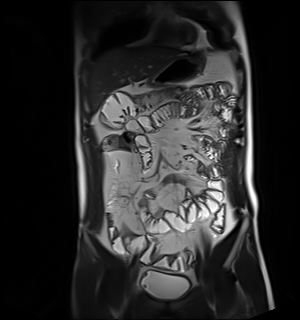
Magnetic resonance enterography at 3 T, coronal T2 HASTE.
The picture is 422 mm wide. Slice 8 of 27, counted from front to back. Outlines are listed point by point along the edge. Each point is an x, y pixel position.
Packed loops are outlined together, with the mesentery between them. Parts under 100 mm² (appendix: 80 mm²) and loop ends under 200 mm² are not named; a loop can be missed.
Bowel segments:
- Stomach: outline (196, 52) (203, 54) (206, 59) (205, 67) (198, 76) (184, 81) (164, 81) (159, 86) (148, 85) (148, 80) (155, 78) (175, 61)
- Small intestine: outline (223, 80) (231, 83) (236, 99) (234, 107) (231, 110) (232, 123) (227, 131) (227, 144) (223, 152) (221, 153) (219, 161) (215, 162) (212, 159) (208, 158) (201, 149) (200, 144) (191, 138) (194, 134) (202, 134) (210, 136) (215, 143) (220, 139) (218, 130) (223, 122) (212, 112) (212, 105) (218, 99) (204, 99) (201, 101) (204, 103) (205, 106) (197, 115) (187, 118) (166, 119) (163, 127) (160, 128) (157, 132) (145, 133) (150, 142) (150, 150) (152, 153) (152, 162) (149, 170) (145, 174) (141, 171) (142, 160) (140, 155) (133, 149) (129, 152) (123, 150) (102, 150) (100, 145) (102, 139) (111, 133) (120, 135) (125, 132) (125, 124) (129, 120) (132, 119) (136, 121) (138, 117) (149, 115) (152, 111) (161, 105) (176, 101) (183, 94) (184, 90) (188, 89) (193, 85) (202, 85) (205, 83); outline (107, 212) (111, 213) (113, 224) (119, 232) (121, 230) (122, 224) (125, 223) (128, 229) (133, 233) (144, 236) (148, 240) (146, 250) (128, 255) (117, 253) (107, 239) (107, 221) (105, 217) (105, 213); outline (186, 154) (192, 154) (206, 167) (210, 164) (217, 164) (221, 167) (223, 175) (220, 179) (224, 184) (224, 197) (218, 202) (220, 205) (214, 212) (210, 213) (203, 219) (197, 217) (189, 229) (184, 232) (178, 231) (171, 226) (169, 231) (164, 233) (148, 233) (140, 221) (141, 209) (137, 205) (138, 201) (144, 197) (144, 191) (152, 189) (156, 194) (155, 198) (149, 200) (151, 215) (157, 210) (159, 206) (162, 207) (164, 211) (173, 211) (177, 214) (178, 207) (184, 200) (186, 187) (189, 188) (193, 197) (198, 194) (200, 190) (207, 188) (207, 179) (197, 173) (195, 163) (187, 161) (184, 158) (183, 155); outline (170, 173) (180, 174) (186, 180) (186, 184) (182, 185) (177, 182) (170, 182) (161, 187) (161, 181) (166, 175)
- Ascending colon: outline (110, 95) (115, 98) (124, 112) (124, 126) (118, 130) (110, 130) (106, 128) (98, 119) (100, 110)
- Transverse colon: outline (166, 85) (185, 86) (186, 88) (177, 98) (172, 96) (137, 114) (126, 115) (121, 105) (114, 96) (115, 92) (119, 90) (125, 91) (131, 95) (140, 95) (159, 89)
- Sigmoid colon: outline (147, 234) (156, 238) (159, 242) (150, 259) (151, 263) (154, 262) (162, 254) (173, 254) (177, 252) (180, 253) (179, 255) (186, 262) (186, 255) (183, 252) (183, 250) (185, 247) (187, 247) (193, 254) (193, 264) (189, 266) (186, 271) (183, 270) (181, 272) (168, 271) (160, 268) (140, 264) (139, 257) (147, 250) (149, 246) (149, 240) (146, 237); outline (224, 202) (226, 203) (225, 229) (222, 233) (216, 233) (209, 227) (209, 224) (214, 217) (214, 213) (219, 209) (221, 204)